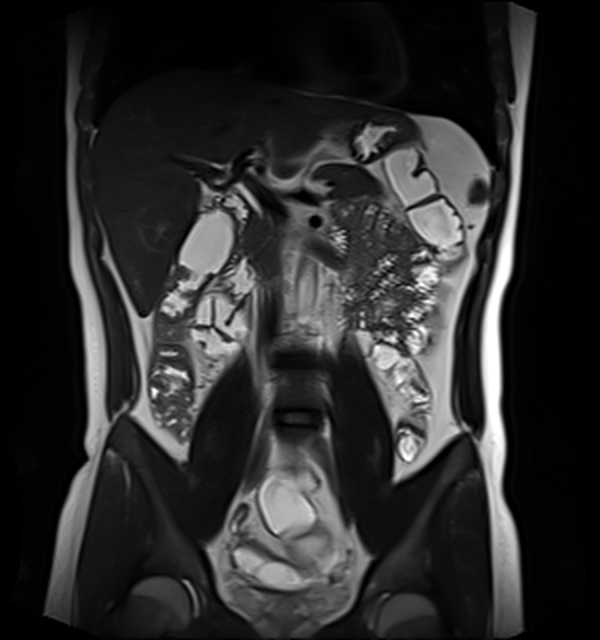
Bowel MRI (enterography), T2-weighted, coronal plane.
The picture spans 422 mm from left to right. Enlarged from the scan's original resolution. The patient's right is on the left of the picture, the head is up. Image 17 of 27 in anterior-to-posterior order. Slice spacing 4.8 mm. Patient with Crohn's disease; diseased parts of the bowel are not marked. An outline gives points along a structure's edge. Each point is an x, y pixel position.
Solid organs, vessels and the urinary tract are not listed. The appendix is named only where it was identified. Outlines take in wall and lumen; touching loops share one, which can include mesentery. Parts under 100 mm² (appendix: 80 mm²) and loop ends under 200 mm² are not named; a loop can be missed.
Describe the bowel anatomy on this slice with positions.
This slice shows the stomach to the left of the midline, the duodenum on both sides of the midline, the small intestine (jejunum and ileum) on both sides of the midline, the cecum to the right of the midline, the ascending colon to the right of the midline, the transverse colon on both sides of the midline, the descending colon to the left of the midline, the sigmoid colon and the rectum.
The stomach occupies outline 378,110 391,110 411,118 419,128 419,137 375,161 358,163 348,151 348,134 358,122.
The duodenum appears in 3 parts: outline 234,184 241,184 243,193 251,204 251,217 241,229 230,212 218,205 220,198; outline 232,252 247,254 267,284 269,297 259,313 250,313 243,305 232,301 218,285 218,274 228,263; outline 338,202 353,204 353,211 343,220 347,230 347,251 343,255 330,243 330,230 336,219 334,206.
The small intestine (jejunum and ileum) lies in 3 separate regions: outline 210,290 221,290 251,314 249,333 241,340 239,349 215,361 208,359 198,344 188,337 188,320 200,296; outline 240,504 249,508 249,513 239,528 244,538 255,540 274,556 287,560 300,570 313,568 321,575 314,575 297,589 280,591 268,589 238,573 230,563 230,550 238,541 230,531 230,520; outline 360,198 385,206 415,234 439,266 437,303 425,318 429,333 423,351 417,355 389,341 372,343 367,333 344,329 338,323 338,286 340,274 346,267 344,254 348,251 348,230 344,220 354,211 352,200.
The cecum lies at outline 156,380 161,380 172,390 179,392 185,404 185,411 189,416 189,433 181,443 152,417 148,384.
The ascending colon is seen at outline 174,258 177,265 188,272 211,274 221,270 201,292 193,313 185,322 181,343 191,356 195,372 191,401 187,405 182,394 161,379 149,383 146,379 152,349 152,320 174,269.
The transverse colon appears in 2 parts: outline 210,206 225,208 235,220 237,239 233,251 227,263 217,271 200,273 182,269 176,259 176,246 188,233 190,222; outline 408,144 417,146 423,154 425,167 433,174 433,183 421,197 402,205 386,181 382,160 386,154.
The descending colon lies in 3 separate regions: outline 412,404 427,410 425,437 417,459 402,461 392,451 390,440 392,432 402,422 412,419; outline 434,176 439,191 463,218 465,228 467,255 449,275 442,275 434,254 414,233 404,213 404,206 421,198 434,183; outline 434,306 437,306 441,312 443,325 439,330 437,343 429,353 426,353 424,350 430,333 426,325 426,318.
The sigmoid colon appears in 2 parts: outline 268,476 285,476 293,480 317,510 319,525 292,541 287,546 289,551 264,529 256,509 256,490; outline 374,342 395,344 415,356 415,361 431,388 429,413 425,407 406,403 386,374 372,363 366,354 370,344.
The rectum lies at outline 316,526 327,530 331,547 311,569 300,569 292,559 288,546 309,534.